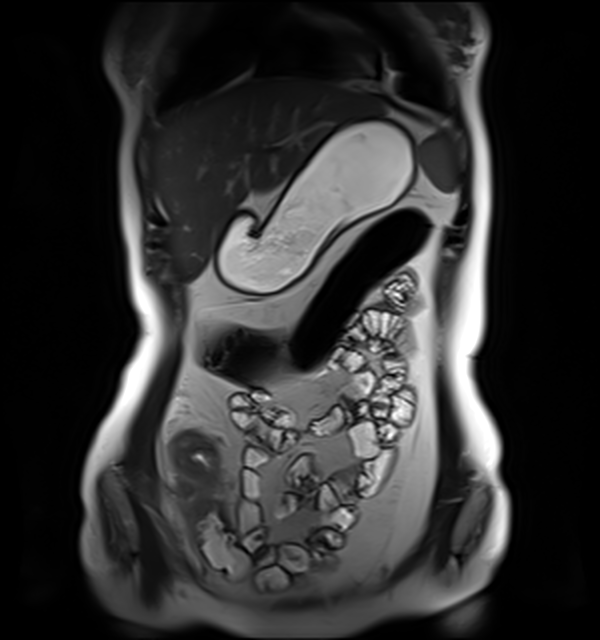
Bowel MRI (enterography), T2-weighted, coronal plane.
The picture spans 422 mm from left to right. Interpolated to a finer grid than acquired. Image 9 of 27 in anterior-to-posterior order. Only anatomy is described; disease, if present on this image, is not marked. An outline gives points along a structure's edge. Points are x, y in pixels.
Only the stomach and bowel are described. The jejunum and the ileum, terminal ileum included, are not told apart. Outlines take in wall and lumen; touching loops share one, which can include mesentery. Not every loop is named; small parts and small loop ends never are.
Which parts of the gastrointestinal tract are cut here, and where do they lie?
The slice passes through the stomach on both sides of the midline, the small intestine on both sides of the midline, the cecum to the right of the midline, the ascending colon to the right of the midline and the transverse colon on both sides of the midline.
The stomach is seen at outline 364,118 393,120 411,134 417,175 409,191 391,207 346,229 325,250 315,267 289,289 277,295 258,297 226,287 214,271 214,248 226,222 238,210 251,210 263,220 288,180 314,148 334,128.
Small intestine: outline 404,270 415,272 417,293 425,300 425,309 417,314 413,324 415,351 405,356 409,364 407,383 417,390 417,411 413,423 401,430 395,442 399,457 393,473 375,495 357,500 359,519 347,530 345,545 335,552 339,560 337,567 308,571 295,585 277,593 256,591 252,583 255,567 239,581 226,581 222,572 210,567 190,541 190,526 184,510 188,502 199,500 206,488 199,481 192,481 176,465 178,458 184,452 191,452 192,448 213,446 217,450 219,463 215,471 219,470 221,476 221,495 227,500 229,525 235,528 236,504 240,499 240,454 244,446 254,440 234,427 226,400 234,392 249,392 252,388 267,390 274,406 295,414 295,427 301,432 297,443 257,468 261,476 259,503 263,523 267,526 267,541 270,544 303,544 314,528 326,523 326,516 311,507 300,507 285,519 274,517 274,508 282,494 292,489 286,481 286,470 292,460 309,452 313,456 313,469 322,480 336,470 353,468 360,463 352,453 345,429 321,437 306,431 308,422 323,416 338,401 340,394 358,397 352,376 347,371 338,369 320,373 320,370 356,316 364,308 379,304 382,288, minus the area inside outline 356,346 365,348 372,354 379,354 379,367 383,372 381,375 378,375 368,365 366,356 358,351.
The cecum occupies outline 180,472 183,472 187,479 197,486 197,491 189,499 184,499 176,493 174,480.
The ascending colon lies at outline 190,428 199,428 206,434 211,434 215,441 211,445 184,449 179,455 172,453 168,449 170,438 176,432.
Transverse colon: outline 402,206 417,206 431,218 433,231 425,247 363,300 337,345 311,375 288,377 267,387 250,389 230,383 196,363 196,334 214,324 243,326 260,332 285,330 289,334 332,266 356,236 376,218.